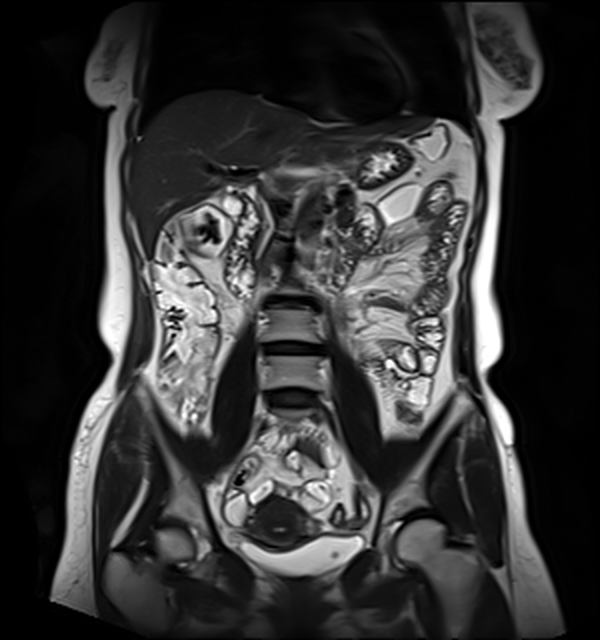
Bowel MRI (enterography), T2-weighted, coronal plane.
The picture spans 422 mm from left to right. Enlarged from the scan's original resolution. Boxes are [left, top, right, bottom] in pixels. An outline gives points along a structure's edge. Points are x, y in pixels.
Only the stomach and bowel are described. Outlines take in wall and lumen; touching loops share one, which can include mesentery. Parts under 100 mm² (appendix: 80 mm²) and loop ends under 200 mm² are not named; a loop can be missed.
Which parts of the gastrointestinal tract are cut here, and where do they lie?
The stomach lies in 2 separate regions: box [266, 176, 309, 197]; box [346, 138, 413, 187].
Duodenum, 2 separate parts: outline 244,192 253,198 255,207 265,220 265,229 255,238 251,250 251,259 257,272 257,287 253,299 245,303 238,301 228,291 222,279 222,270 228,257 228,244 236,235 236,224 242,219 244,209 238,196; box [332, 240, 359, 291].
The jejunum/ileum lies in 2 separate regions: outline 272,426 309,426 325,436 327,447 337,458 331,478 331,501 319,511 306,511 299,503 272,493 255,506 253,515 243,525 228,525 220,511 222,494 246,454 259,454 261,467 245,482 244,490 251,490 266,478 273,478 290,488 304,481 295,471 284,467 281,455 256,445 256,438; outline 436,180 444,186 451,184 453,195 467,204 467,213 455,257 447,268 449,299 441,310 443,319 439,318 445,341 437,356 429,401 425,407 412,407 405,401 394,403 393,397 374,387 360,365 360,344 364,340 393,338 416,345 416,338 406,331 410,314 385,307 368,309 364,294 372,288 381,288 384,292 399,292 407,288 413,294 424,283 420,256 428,247 428,238 410,239 389,255 376,253 362,257 358,248 348,243 346,236 354,210 360,204 371,204 383,224 381,243 389,242 416,215 424,203 428,186.
The cecum lies at box [158, 356, 219, 427].
Ascending colon: box [148, 202, 235, 359].
The transverse colon appears in 2 parts: outline 404,182 417,182 427,186 423,203 413,217 388,227 378,217 376,202; box [410, 124, 449, 161].
Sigmoid colon, 2 separate parts: box [328, 502, 347, 529]; box [392, 402, 425, 429].